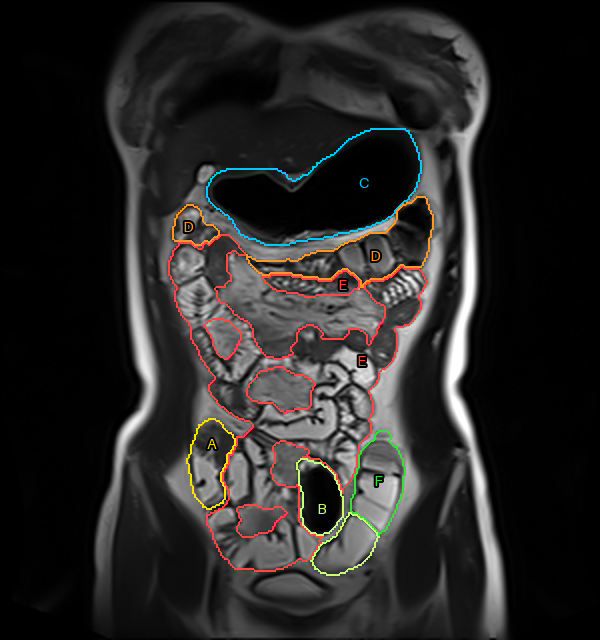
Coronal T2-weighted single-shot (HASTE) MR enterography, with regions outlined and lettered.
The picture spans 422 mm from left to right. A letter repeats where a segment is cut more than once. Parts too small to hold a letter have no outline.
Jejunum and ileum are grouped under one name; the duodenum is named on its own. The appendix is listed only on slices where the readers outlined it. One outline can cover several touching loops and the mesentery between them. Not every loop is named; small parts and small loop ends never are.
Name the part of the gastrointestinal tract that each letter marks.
A: cecum
B: sigmoid colon
C: stomach
D: transverse colon
E: small intestine
F: descending colon